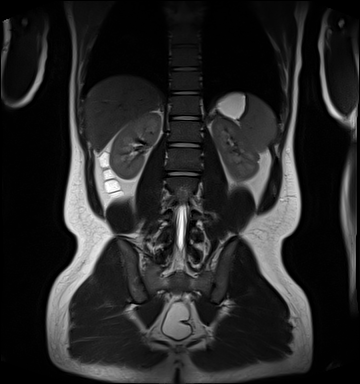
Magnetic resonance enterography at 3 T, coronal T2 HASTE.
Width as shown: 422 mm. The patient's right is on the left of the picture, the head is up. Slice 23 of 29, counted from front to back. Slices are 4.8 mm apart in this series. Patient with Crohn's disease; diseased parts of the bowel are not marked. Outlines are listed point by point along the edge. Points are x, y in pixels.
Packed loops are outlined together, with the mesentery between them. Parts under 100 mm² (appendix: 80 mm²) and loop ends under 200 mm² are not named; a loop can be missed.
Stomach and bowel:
- Stomach: outline (230, 92) (242, 92) (246, 96) (245, 110) (238, 119) (229, 118) (215, 108) (217, 100)
- Ascending colon: outline (103, 150) (108, 152) (109, 166) (113, 171) (123, 193) (123, 195) (119, 198) (111, 197) (104, 189) (102, 170) (96, 162) (97, 154)
- Rectum: outline (178, 299) (184, 300) (190, 306) (191, 316) (189, 322) (192, 327) (192, 334) (183, 340) (175, 341) (162, 333) (161, 323) (170, 304)